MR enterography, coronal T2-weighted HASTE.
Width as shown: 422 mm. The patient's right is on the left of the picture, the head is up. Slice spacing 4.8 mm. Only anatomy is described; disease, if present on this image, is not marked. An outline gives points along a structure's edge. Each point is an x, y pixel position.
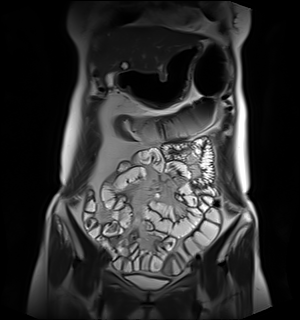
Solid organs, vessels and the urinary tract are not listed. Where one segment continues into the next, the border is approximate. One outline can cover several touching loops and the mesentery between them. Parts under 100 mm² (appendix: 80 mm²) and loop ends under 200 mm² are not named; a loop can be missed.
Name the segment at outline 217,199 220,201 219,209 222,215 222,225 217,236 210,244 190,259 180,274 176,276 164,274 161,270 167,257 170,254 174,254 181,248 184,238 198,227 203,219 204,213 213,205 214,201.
Sigmoid colon.
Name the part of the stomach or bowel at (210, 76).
Transverse colon.
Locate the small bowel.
Outline 211,133 214,133 212,148 214,153 213,163 216,175 213,183 219,190 219,195 214,198 212,205 203,213 202,219 197,227 188,235 177,240 175,246 168,253 159,271 151,272 139,270 125,273 115,269 112,266 109,252 95,239 92,238 83,226 82,212 86,192 89,189 92,189 94,192 96,203 94,217 97,221 100,224 109,222 112,220 111,211 105,208 103,205 99,192 103,181 116,170 121,161 130,161 131,157 137,151 150,147 158,148 162,143 167,141 192,141 198,137 209,135, minus the area inside outline 190,159 197,160 197,165 200,170 200,175 193,178 192,177 192,171 189,168 187,163, outline 146,165 151,165 157,173 164,173 172,180 177,186 176,190 173,193 173,197 181,204 178,206 174,206 157,200 161,196 161,194 157,191 153,194 154,199 150,200 143,208 141,220 143,227 150,235 155,237 152,250 140,248 138,241 140,234 137,229 131,230 126,238 120,238 134,220 133,207 130,203 129,198 123,191 130,184 135,184 147,176 and outline 112,238 116,238 117,239 118,239 115,245 113,245 111,243 111,239.
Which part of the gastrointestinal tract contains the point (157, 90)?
Stomach.
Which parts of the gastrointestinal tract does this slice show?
The slice passes through the stomach on both sides, the small bowel on both sides, the transverse colon on both sides and the sigmoid colon.